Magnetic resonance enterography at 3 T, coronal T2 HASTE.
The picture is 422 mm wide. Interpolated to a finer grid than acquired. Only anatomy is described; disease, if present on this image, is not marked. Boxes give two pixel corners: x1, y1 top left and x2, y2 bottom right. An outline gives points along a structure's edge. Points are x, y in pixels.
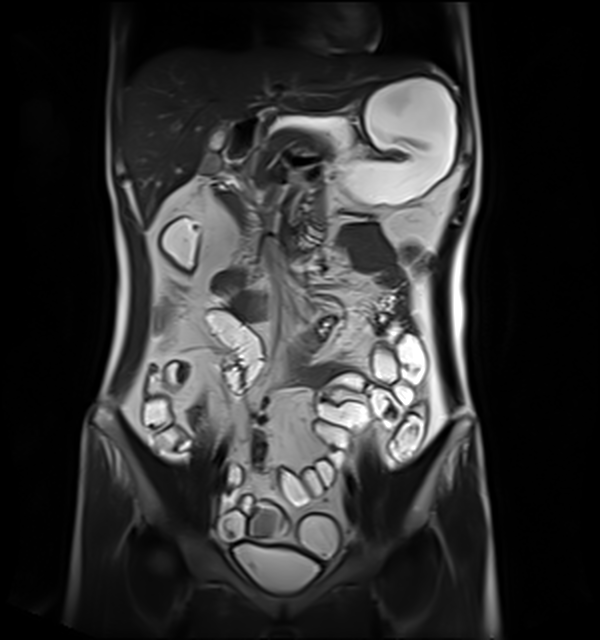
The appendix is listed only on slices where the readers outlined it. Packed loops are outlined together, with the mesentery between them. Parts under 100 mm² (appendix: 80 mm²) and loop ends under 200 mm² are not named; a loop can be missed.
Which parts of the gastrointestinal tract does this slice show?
Seen on this image: the stomach, the duodenum, the small bowel on both sides of the midline, the ascending colon on the patient's right, the transverse colon on the patient's left, the descending colon on the patient's left and the sigmoid colon.
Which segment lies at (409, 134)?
Stomach.
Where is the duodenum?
Outline 262,104 275,104 275,115 257,128 257,137 253,140 253,149 247,163 239,171 226,171 218,155 220,148 234,124 247,120; box x1=294 y1=192 x2=329 y2=251.
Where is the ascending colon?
Box x1=152 y1=216 x2=201 y2=333.
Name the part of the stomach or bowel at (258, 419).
Small bowel.
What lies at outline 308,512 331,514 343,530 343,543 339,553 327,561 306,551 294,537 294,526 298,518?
Sigmoid colon.